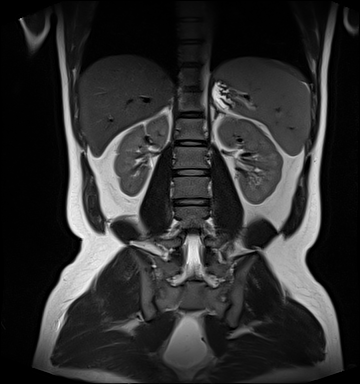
Coronal T2-weighted MRI of the abdomen and pelvis (MR enterography).
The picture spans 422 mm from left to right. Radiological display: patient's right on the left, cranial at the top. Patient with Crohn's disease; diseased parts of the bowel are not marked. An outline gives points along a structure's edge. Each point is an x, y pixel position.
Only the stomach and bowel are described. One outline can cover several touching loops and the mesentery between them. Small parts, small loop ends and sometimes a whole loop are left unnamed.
This slice shows the stomach on the patient's left, the sigmoid colon and the rectum.
The stomach occupies outline (216, 80) (222, 82) (228, 89) (228, 92) (226, 94) (227, 98) (225, 100) (226, 104) (224, 107) (217, 107) (210, 96) (210, 86).
Sigmoid colon: outline (186, 316) (193, 317) (199, 322) (201, 332) (203, 334) (201, 337) (198, 337) (183, 323) (181, 320).
The rectum lies at outline (180, 321) (198, 338) (202, 338) (208, 348) (204, 360) (191, 368) (172, 367) (166, 364) (162, 358) (169, 338).